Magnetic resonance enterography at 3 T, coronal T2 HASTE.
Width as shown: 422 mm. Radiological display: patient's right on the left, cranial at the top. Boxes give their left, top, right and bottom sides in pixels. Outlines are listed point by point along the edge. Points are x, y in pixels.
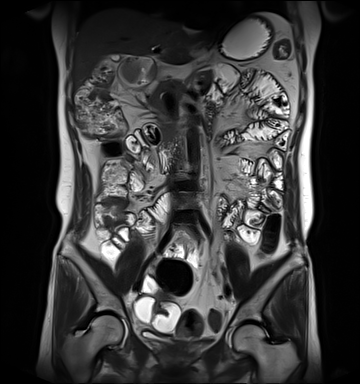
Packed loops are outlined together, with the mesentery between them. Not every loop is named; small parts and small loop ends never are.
This slice shows the stomach, the duodenum on both sides of the midline, the small intestine (jejunum and ileum) on both sides of the midline, the cecum on the patient's right, the ascending colon on the patient's right, the descending colon on the patient's left and the sigmoid colon.
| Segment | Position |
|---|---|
| stomach | box left=156, top=65, right=174, bottom=80; box left=217, top=14, right=274, bottom=61 |
| duodenum | box left=118, top=55, right=156, bottom=87; box left=158, top=140, right=182, bottom=173; outline (205, 100) (214, 103) (219, 108) (215, 111) (212, 137) (210, 139) (206, 137) (203, 127) (205, 120) |
| small intestine (jejunum and ileum) | outline (164, 193) (168, 196) (168, 211) (165, 220) (158, 222) (153, 232) (147, 235) (134, 232) (122, 250) (117, 242) (111, 241) (113, 238) (112, 233) (103, 229) (108, 228) (103, 220) (104, 217) (108, 216) (111, 218) (117, 211) (130, 211) (136, 215) (142, 208) (153, 204) (157, 198); box left=121, top=122, right=160, bottom=192; outline (146, 274) (152, 276) (158, 286) (158, 290) (150, 295) (156, 300) (152, 310) (153, 315) (158, 313) (164, 314) (167, 311) (160, 306) (160, 301) (172, 301) (180, 307) (182, 313) (180, 314) (174, 331) (171, 333) (159, 332) (149, 323) (140, 321) (134, 313) (132, 304) (136, 298) (141, 296) (141, 286); outline (177, 240) (184, 240) (194, 246) (195, 255) (197, 258) (196, 267) (179, 257) (167, 257) (164, 255) (165, 250); outline (218, 63) (228, 63) (240, 70) (254, 68) (270, 73) (286, 92) (290, 105) (289, 126) (291, 133) (288, 138) (282, 168) (284, 178) (283, 203) (280, 209) (271, 212) (265, 218) (260, 227) (261, 236) (254, 245) (248, 244) (233, 236) (229, 238) (225, 236) (227, 232) (222, 227) (217, 214) (217, 201) (221, 194) (224, 194) (231, 203) (236, 199) (244, 199) (248, 195) (249, 190) (246, 186) (248, 178) (240, 171) (238, 162) (241, 158) (255, 160) (259, 157) (264, 157) (273, 143) (270, 140) (245, 140) (222, 146) (216, 142) (217, 136) (225, 131) (232, 128) (242, 130) (251, 121) (245, 113) (246, 108) (242, 102) (226, 103) (220, 108) (214, 102) (205, 99) (205, 95) (211, 83) (215, 81) (213, 80) (212, 68), excluding the area inside outline (234, 225) (234, 232) (233, 233) (233, 232) (231, 230) (231, 229) (234, 226) |
| cecum | outline (99, 228) (110, 232) (112, 235) (111, 240) (117, 243) (121, 250) (119, 255) (113, 260) (105, 258) (100, 251) (100, 240) (96, 232) |
| ascending colon | box left=74, top=65, right=128, bottom=140; outline (110, 141) (121, 141) (123, 145) (124, 151) (119, 157) (121, 164) (128, 171) (127, 182) (124, 186) (128, 191) (126, 198) (127, 206) (124, 210) (115, 211) (111, 217) (108, 215) (104, 216) (102, 220) (107, 228) (100, 228) (94, 222) (95, 198) (100, 190) (99, 169) (105, 159) (101, 151) (101, 146) |
| descending colon | outline (274, 213) (280, 215) (279, 227) (269, 233) (263, 232) (263, 226) (266, 218); box left=272, top=38, right=291, bottom=59 |
| sigmoid colon | box left=156, top=258, right=192, bottom=295; box left=175, top=309, right=203, bottom=337; box left=208, top=309, right=221, bottom=334; outline (279, 228) (279, 239) (274, 252) (266, 254) (259, 253) (258, 248) (262, 234) (269, 234) |